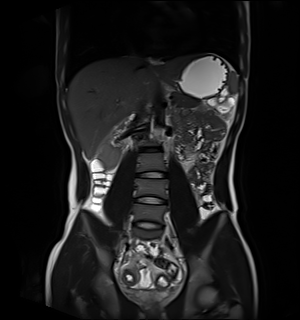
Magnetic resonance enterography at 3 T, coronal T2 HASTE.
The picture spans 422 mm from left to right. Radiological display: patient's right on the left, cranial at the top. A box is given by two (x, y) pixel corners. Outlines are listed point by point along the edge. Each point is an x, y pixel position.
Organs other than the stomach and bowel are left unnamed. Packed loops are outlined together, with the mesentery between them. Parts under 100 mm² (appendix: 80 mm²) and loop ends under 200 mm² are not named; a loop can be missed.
{"stomach": "box (177, 54)-(228, 99)", "duodenum": "outline (132, 112) (134, 112) (136, 115) (130, 122) (129, 126) (125, 129) (117, 138) (114, 138) (115, 132) (121, 127) (124, 120)", "small intestine": "outline (137, 239) (142, 241) (150, 240) (159, 245) (163, 254) (162, 256) (164, 257) (157, 256) (153, 259) (153, 261) (157, 267) (163, 268) (165, 270) (168, 281) (167, 286) (158, 286) (152, 280) (149, 286) (141, 287) (136, 282) (130, 284) (125, 280) (124, 271) (126, 269) (134, 276) (136, 281) (138, 280) (138, 270) (140, 267) (137, 263) (140, 260) (142, 260) (149, 268) (153, 281) (158, 275) (166, 274) (165, 271) (155, 267) (153, 264) (153, 260) (147, 258) (142, 252) (133, 251) (131, 255) (127, 258) (127, 262) (123, 263) (125, 254) (133, 248) (135, 241); outline (174, 107) (178, 109) (190, 108) (198, 113) (204, 112) (206, 110) (212, 110) (215, 115) (225, 124) (226, 132) (223, 138) (219, 141) (214, 166) (209, 175) (208, 181) (210, 188) (200, 196) (191, 187) (186, 170) (176, 156) (174, 139) (177, 131) (169, 117) (169, 112), not counting the area inside outline (195, 153) (196, 153) (196, 158) (193, 158) (192, 154)", "ascending colon": "box (89, 157)-(113, 211)", "descending colon": "outline (210, 189) (212, 193) (213, 206) (207, 206) (202, 204) (200, 199) (200, 197); outline (224, 86) (227, 87) (228, 95) (235, 99) (235, 104) (228, 112) (223, 114) (211, 107) (207, 103) (207, 100) (221, 93)", "sigmoid colon": "outline (157, 257) (166, 258) (178, 267) (181, 267) (183, 269) (183, 278) (181, 281) (176, 283) (172, 282) (167, 287) (162, 287) (169, 285) (168, 274) (163, 267) (159, 267) (155, 264) (154, 259); box (198, 205)-(213, 219)"}